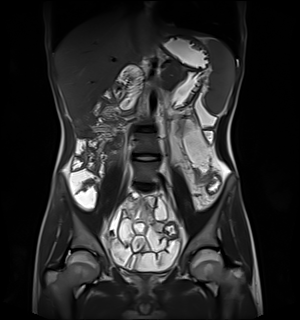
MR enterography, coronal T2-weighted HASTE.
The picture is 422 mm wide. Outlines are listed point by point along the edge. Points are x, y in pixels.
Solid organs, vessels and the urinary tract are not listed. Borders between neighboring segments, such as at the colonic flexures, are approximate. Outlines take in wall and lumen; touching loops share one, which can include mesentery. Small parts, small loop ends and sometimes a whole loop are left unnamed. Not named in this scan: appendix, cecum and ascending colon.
The stomach is seen at outline (174, 35) (190, 37) (200, 41) (209, 55) (209, 64) (204, 70) (205, 77) (199, 92) (185, 107) (181, 109) (174, 109) (171, 106) (170, 94) (175, 86) (183, 79) (187, 68) (167, 54) (160, 47) (160, 44) (163, 40).
The duodenum occupies outline (130, 63) (142, 68) (144, 72) (143, 88) (135, 105) (128, 110) (123, 110) (119, 106) (119, 102) (125, 93) (125, 89) (122, 86) (117, 86) (114, 83) (114, 80) (119, 71) (125, 65).
The small intestine lies in 2 separate regions: outline (114, 84) (117, 87) (122, 87) (124, 89) (124, 93) (118, 102) (118, 106) (123, 111) (125, 111) (121, 113) (126, 121) (125, 125) (121, 129) (124, 140) (122, 146) (106, 162) (105, 173) (96, 184) (97, 199) (95, 206) (91, 209) (86, 209) (77, 203) (73, 193) (71, 193) (70, 191) (68, 182) (69, 164) (74, 155) (76, 124) (81, 120) (81, 113) (84, 110) (89, 109) (101, 93), excluding the area inside outline (103, 142) (103, 144) (101, 147) (101, 149) (100, 150) (100, 151) (98, 151) (98, 150) (100, 147) (100, 145) and outline (89, 180) (94, 180) (95, 182) (93, 182) (90, 184) (88, 184) (87, 182); outline (132, 191) (136, 191) (142, 196) (161, 195) (166, 205) (168, 217) (163, 223) (162, 234) (172, 240) (178, 239) (181, 244) (179, 252) (174, 261) (166, 268) (145, 271) (128, 269) (116, 263) (110, 253) (109, 242) (106, 237) (110, 220) (119, 206) (123, 203) (127, 195), excluding the area inside outline (135, 205) (140, 205) (146, 212) (150, 213) (154, 221) (149, 224) (147, 224) (142, 220) (132, 221) (128, 215) (127, 209) (131, 209).
The transverse colon lies at outline (184, 115) (190, 116) (197, 123) (209, 147) (211, 160) (210, 176) (201, 184) (196, 183) (194, 180) (192, 164) (187, 156) (183, 144) (182, 124) (180, 119).
Descending colon, 2 separate parts: outline (200, 93) (201, 94) (202, 105) (209, 113) (217, 116) (217, 121) (214, 127) (214, 141) (212, 146) (208, 142) (206, 136) (198, 124) (193, 110) (193, 103); outline (214, 172) (220, 175) (221, 183) (217, 191) (210, 195) (206, 190) (205, 183) (209, 180).
The sigmoid colon occupies outline (170, 221) (173, 221) (177, 225) (179, 234) (176, 238) (171, 238) (164, 230) (165, 225).